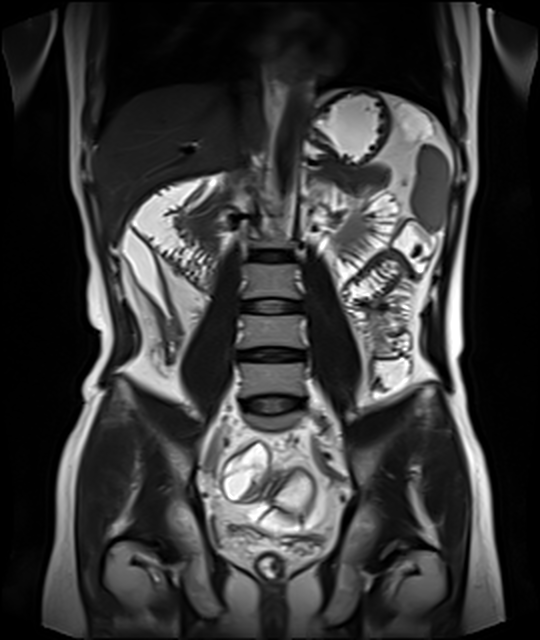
Coronal T2-weighted single-shot (HASTE) MR enterography.
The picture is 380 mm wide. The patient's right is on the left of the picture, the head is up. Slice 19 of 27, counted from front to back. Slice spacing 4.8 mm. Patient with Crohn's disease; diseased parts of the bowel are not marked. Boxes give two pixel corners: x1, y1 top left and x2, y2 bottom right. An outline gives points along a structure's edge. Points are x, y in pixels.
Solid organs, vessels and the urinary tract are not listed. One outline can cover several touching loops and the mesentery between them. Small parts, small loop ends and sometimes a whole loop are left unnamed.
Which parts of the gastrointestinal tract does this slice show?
The slice passes through the stomach on the patient's left, the duodenum on the patient's right, the small intestine on the patient's left, the cecum on the patient's right, the ascending colon on the patient's right, the descending colon on the patient's left, the sigmoid colon and the rectum.
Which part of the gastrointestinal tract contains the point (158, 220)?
Duodenum.
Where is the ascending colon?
Outline 128,226 159,256 173,307 185,326 183,335 160,333 160,326 152,315 152,304 136,285 120,251 122,234.
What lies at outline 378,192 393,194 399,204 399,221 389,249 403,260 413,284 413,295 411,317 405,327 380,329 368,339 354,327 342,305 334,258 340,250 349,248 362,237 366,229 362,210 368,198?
Small intestine.
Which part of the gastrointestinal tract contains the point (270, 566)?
Rectum.
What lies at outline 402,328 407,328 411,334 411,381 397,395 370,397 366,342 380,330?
Descending colon.
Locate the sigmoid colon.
Box x1=220 y1=440 x2=317 y2=537.